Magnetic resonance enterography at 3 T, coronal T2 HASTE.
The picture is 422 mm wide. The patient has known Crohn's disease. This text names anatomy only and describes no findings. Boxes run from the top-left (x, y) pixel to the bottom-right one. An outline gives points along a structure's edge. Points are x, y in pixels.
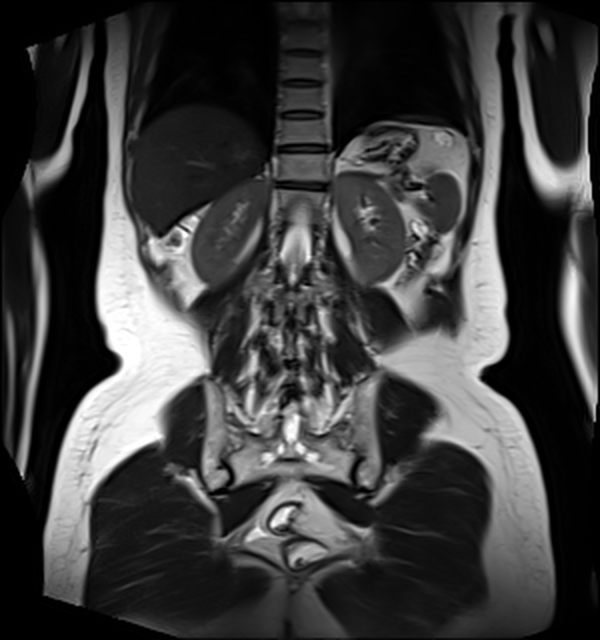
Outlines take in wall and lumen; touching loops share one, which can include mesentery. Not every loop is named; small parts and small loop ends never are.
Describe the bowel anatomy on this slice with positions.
This slice shows the stomach on the patient's left, the ascending colon on the patient's right, the descending colon on the patient's left and the rectum.
The stomach lies at box (340, 126) to (419, 165).
The ascending colon occupies outline 192,214 199,216 199,223 187,249 181,255 174,255 166,247 166,238 182,218.
Descending colon, 2 separate parts: outline 412,218 421,218 425,222 427,237 435,242 435,255 419,271 412,269 407,283 398,285 400,274 410,267 406,252 410,249 408,242 416,235 410,227; box (434, 130) to (453, 149).
The rectum is seen at outline 288,500 297,500 303,504 295,514 293,531 311,536 329,548 323,561 299,571 288,569 280,553 280,544 291,538 292,534 274,535 266,529 268,514 278,504.